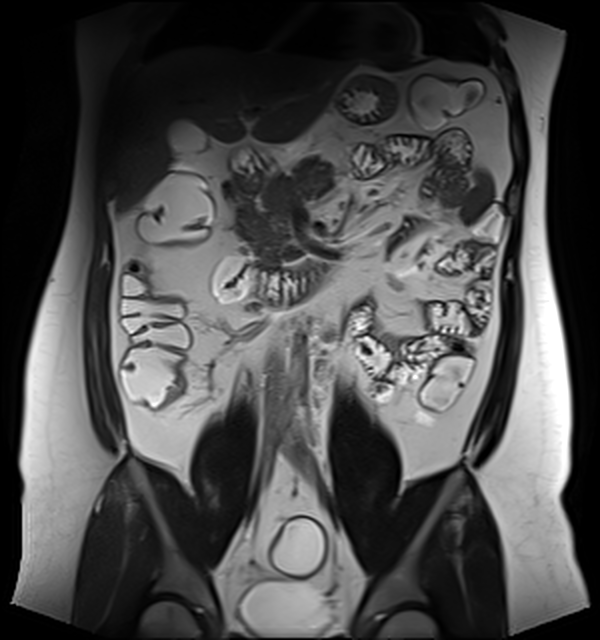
Bowel MRI (enterography), T2-weighted, coronal plane.
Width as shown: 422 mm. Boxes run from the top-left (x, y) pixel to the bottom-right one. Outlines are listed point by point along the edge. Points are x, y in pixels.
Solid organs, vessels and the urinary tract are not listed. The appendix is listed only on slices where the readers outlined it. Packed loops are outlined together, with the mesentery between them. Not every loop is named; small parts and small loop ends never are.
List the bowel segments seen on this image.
The slice passes through the stomach on both sides, the duodenum, the small bowel on both sides, the ascending colon on the right side, the transverse colon on both sides, the descending colon on the left side and the sigmoid colon.
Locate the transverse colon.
Box (142, 170) to (217, 217); box (406, 72) to (487, 131).
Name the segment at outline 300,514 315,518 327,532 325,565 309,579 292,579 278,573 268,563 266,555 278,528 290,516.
Sigmoid colon.
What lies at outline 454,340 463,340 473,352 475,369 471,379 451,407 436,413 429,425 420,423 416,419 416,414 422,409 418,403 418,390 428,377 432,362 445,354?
Descending colon.
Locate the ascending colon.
Box (118, 258) to (193, 411); box (134, 208) to (213, 247).
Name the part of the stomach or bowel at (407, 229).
Small bowel.
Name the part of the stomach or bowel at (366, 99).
Stomach.